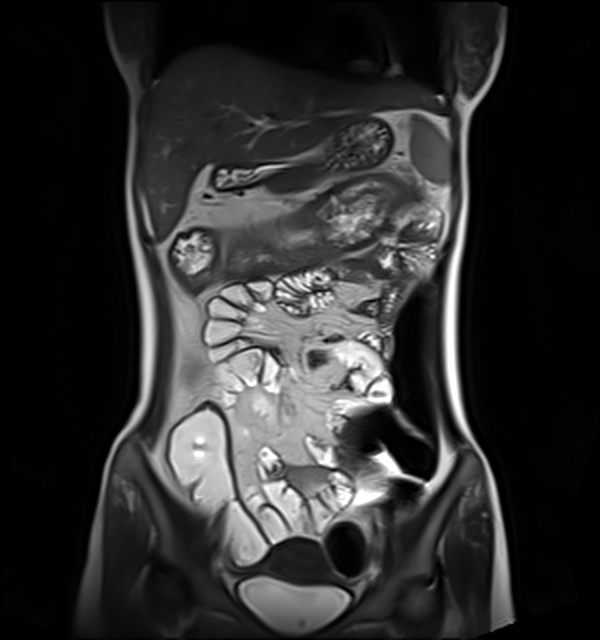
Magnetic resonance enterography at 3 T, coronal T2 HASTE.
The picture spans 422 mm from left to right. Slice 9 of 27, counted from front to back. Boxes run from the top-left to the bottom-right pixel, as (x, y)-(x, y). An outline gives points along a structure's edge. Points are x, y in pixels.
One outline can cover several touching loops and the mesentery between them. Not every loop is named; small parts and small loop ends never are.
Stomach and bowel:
- Stomach: outline (284, 160) (301, 161) (280, 169) (243, 193) (220, 193) (208, 183) (210, 172) (218, 164); box (314, 112)-(395, 171)
- Small intestine: outline (408, 240) (433, 240) (437, 242) (437, 251) (435, 259) (422, 265) (415, 277) (409, 280) (397, 306) (393, 347) (387, 362) (393, 392) (391, 405) (360, 405) (345, 424) (345, 441) (353, 448) (351, 475) (355, 480) (355, 495) (351, 505) (342, 509) (321, 535) (290, 537) (272, 545) (267, 557) (255, 567) (234, 565) (222, 547) (222, 518) (218, 510) (194, 505) (188, 492) (174, 481) (164, 461) (168, 430) (204, 402) (217, 406) (227, 424) (231, 471) (240, 500) (248, 488) (260, 485) (256, 454) (262, 446) (273, 448) (286, 466) (313, 466) (314, 462) (304, 447) (304, 436) (311, 434) (326, 444) (337, 444) (336, 436) (328, 429) (328, 414) (336, 398) (352, 397) (345, 389) (338, 389) (348, 370) (332, 355) (332, 344) (326, 338) (334, 334) (353, 338) (362, 328) (373, 324) (373, 319) (352, 313) (348, 304) (377, 296) (382, 282) (379, 279) (372, 279) (369, 283) (338, 281) (333, 286) (337, 296) (335, 301) (307, 317) (292, 317) (275, 301) (270, 301) (263, 313) (256, 313) (247, 322) (245, 333) (253, 338) (254, 344) (279, 350) (281, 363) (285, 366) (279, 378) (281, 391) (270, 395) (259, 385) (248, 387) (239, 394) (231, 409) (214, 399) (214, 366) (200, 339) (200, 330) (206, 321) (206, 302) (224, 284) (240, 278) (293, 272) (348, 252) (351, 252) (348, 256) (359, 256) (366, 250) (354, 250) (374, 244), minus the area inside outline (316, 468) (321, 468) (323, 475) (317, 482) (315, 491) (311, 495) (304, 495) (294, 485) (294, 482) (299, 482) (302, 478) (310, 476) (317, 478); box (306, 348)-(329, 369)
- Transverse colon: outline (372, 172) (397, 172) (415, 182) (423, 199) (441, 212) (441, 231) (431, 239) (400, 239) (392, 235) (379, 243) (293, 271) (210, 283) (199, 293) (190, 293) (170, 269) (168, 254) (172, 242) (178, 232) (190, 226) (203, 226) (220, 234) (255, 230) (270, 220) (281, 218) (296, 202) (323, 194) (332, 184)
- Descending colon: box (390, 284)-(441, 447)
- Sigmoid colon: box (324, 520)-(367, 577); outline (376, 406) (391, 408) (410, 436) (437, 452) (437, 467) (429, 481) (417, 475) (406, 475) (385, 449) (373, 458) (376, 464) (389, 468) (396, 478) (409, 478) (421, 484) (421, 495) (417, 497) (414, 486) (403, 481) (368, 485) (362, 470) (354, 465) (356, 452) (348, 439) (348, 422) (360, 410)